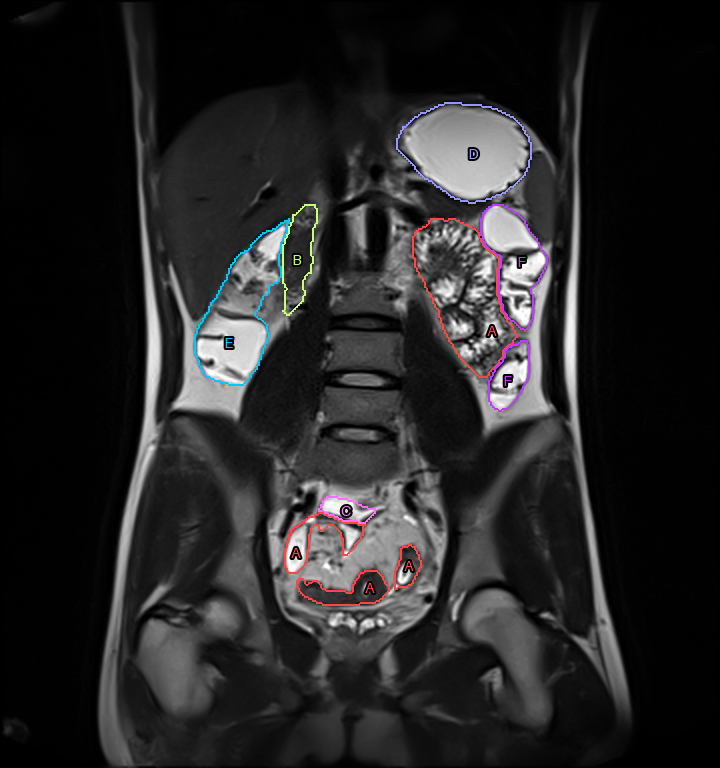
MR enterography, coronal T2-weighted HASTE, with regions outlined and lettered.
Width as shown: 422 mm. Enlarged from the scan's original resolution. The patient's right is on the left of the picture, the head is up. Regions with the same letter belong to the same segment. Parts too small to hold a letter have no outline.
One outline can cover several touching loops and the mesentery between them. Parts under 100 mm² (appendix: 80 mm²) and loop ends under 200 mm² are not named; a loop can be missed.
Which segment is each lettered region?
A: small intestine (jejunum and ileum)
B: duodenum
C: sigmoid colon
D: stomach
E: ascending colon
F: descending colon